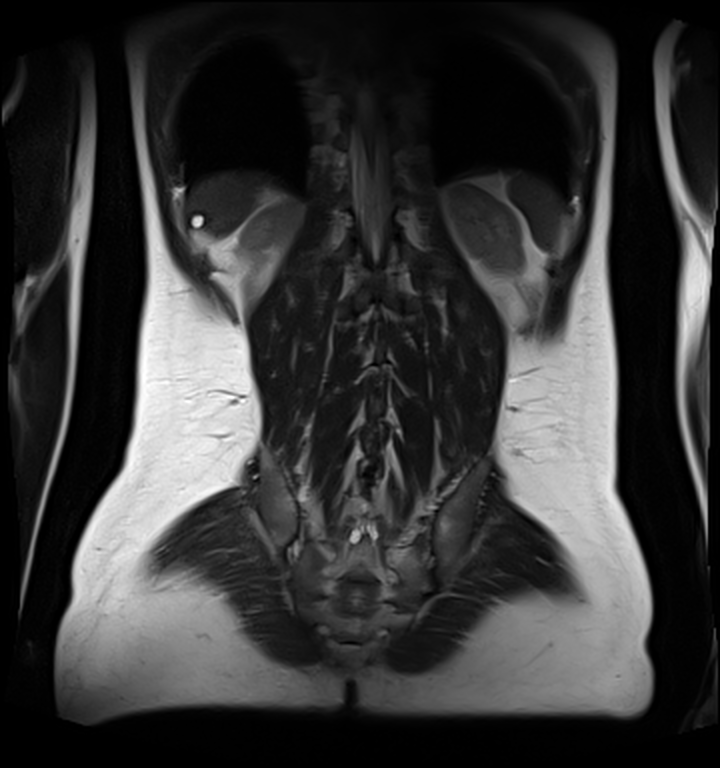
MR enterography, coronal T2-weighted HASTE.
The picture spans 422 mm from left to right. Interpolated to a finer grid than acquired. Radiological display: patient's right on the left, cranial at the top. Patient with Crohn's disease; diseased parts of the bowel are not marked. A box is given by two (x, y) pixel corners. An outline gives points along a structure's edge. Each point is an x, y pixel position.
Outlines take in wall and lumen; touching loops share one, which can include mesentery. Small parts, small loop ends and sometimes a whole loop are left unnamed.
None of the segments from stomach to rectum is seen here.